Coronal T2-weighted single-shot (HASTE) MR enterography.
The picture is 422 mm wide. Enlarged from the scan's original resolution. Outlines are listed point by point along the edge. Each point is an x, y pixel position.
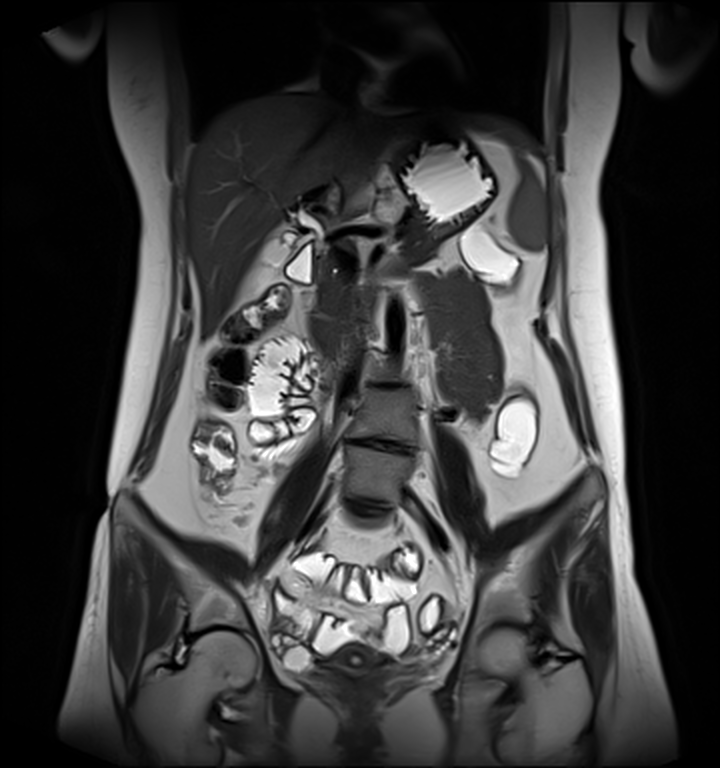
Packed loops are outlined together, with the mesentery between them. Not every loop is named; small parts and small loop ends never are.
{"stomach": "outline (432, 132) (465, 134) (479, 148) (499, 182) (491, 205) (473, 223) (447, 235) (438, 235) (424, 225) (392, 171) (392, 160) (402, 148)", "duodenum": "outline (310, 236) (315, 244) (315, 277) (311, 285) (298, 285) (284, 275) (284, 264); outline (368, 286) (373, 290) (371, 325) (377, 328) (379, 335) (373, 341) (360, 343) (353, 359) (337, 379) (326, 381) (320, 375) (322, 362) (329, 360) (342, 347) (350, 331) (354, 302)", "small intestine (jejunum and ileum)": "outline (282, 334) (307, 340) (321, 360) (321, 385) (311, 394) (317, 419) (287, 453) (277, 459) (262, 459) (246, 435) (250, 412) (244, 401) (244, 386) (260, 344); outline (310, 538) (319, 538) (319, 547) (340, 562) (360, 566) (377, 564) (404, 542) (419, 546) (423, 567) (417, 580) (419, 589) (407, 602) (411, 641) (403, 653) (392, 655) (367, 637) (360, 637) (327, 657) (316, 655) (299, 643) (285, 653) (272, 647) (276, 614) (270, 590) (276, 582) (297, 600) (298, 610) (307, 608) (343, 616) (353, 620) (360, 634) (375, 634) (382, 627) (381, 605) (348, 603) (312, 587) (292, 569) (290, 558); outline (452, 266) (469, 270) (475, 281) (487, 288) (491, 296) (489, 323) (503, 354) (503, 391) (495, 400) (491, 417) (481, 423) (472, 423) (457, 403) (440, 397) (436, 389) (436, 378) (442, 369) (440, 352) (430, 341) (434, 326) (420, 311) (420, 292) (408, 277) (418, 270) (427, 270) (439, 278)", "ascending colon": "outline (204, 414) (229, 422) (237, 440) (237, 469) (221, 503) (212, 501) (212, 488) (200, 483) (200, 464) (188, 445) (196, 420); outline (246, 304) (249, 304) (247, 313) (259, 335) (247, 346) (249, 371) (243, 386) (245, 399) (239, 409) (222, 411) (204, 401) (206, 362) (208, 354) (220, 345) (222, 324)", "transverse colon": "outline (272, 284) (291, 286) (293, 295) (287, 315) (273, 329) (260, 333) (254, 327) (248, 306) (261, 298)", "descending colon": "outline (478, 226) (483, 226) (521, 260) (521, 277) (513, 293) (494, 293) (462, 261) (460, 252) (470, 243); outline (512, 384) (523, 384) (537, 398) (539, 437) (521, 471) (515, 477) (504, 477) (490, 465) (488, 444) (494, 437) (496, 412)", "sigmoid colon": "outline (432, 592) (447, 600) (449, 611) (443, 625) (433, 635) (424, 637) (416, 627) (416, 610)"}